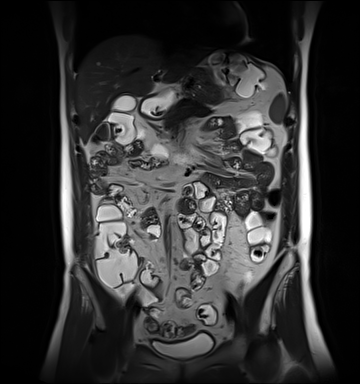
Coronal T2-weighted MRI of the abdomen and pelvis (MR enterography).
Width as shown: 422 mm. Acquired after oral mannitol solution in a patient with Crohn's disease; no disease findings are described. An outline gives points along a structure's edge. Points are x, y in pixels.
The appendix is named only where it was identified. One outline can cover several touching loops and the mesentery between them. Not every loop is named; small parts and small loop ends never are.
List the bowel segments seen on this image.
Seen on this image: the stomach on both sides of the midline, the duodenum on the patient's left, the small intestine (jejunum and ileum) on both sides of the midline, the cecum on the patient's right, the ascending colon on the patient's right, the transverse colon on both sides of the midline, the descending colon on the patient's left and the sigmoid colon.
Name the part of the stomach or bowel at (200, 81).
Stomach.
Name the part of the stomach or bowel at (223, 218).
Small intestine (jejunum and ileum).
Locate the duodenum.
Outline 213,116 226,118 224,124 214,129 202,131 200,129 201,126 207,119.
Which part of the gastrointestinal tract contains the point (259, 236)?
Descending colon.
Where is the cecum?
Outline 128,246 135,250 139,257 139,267 136,275 130,281 110,288 98,278 94,262 104,257 113,248 117,247 124,252.